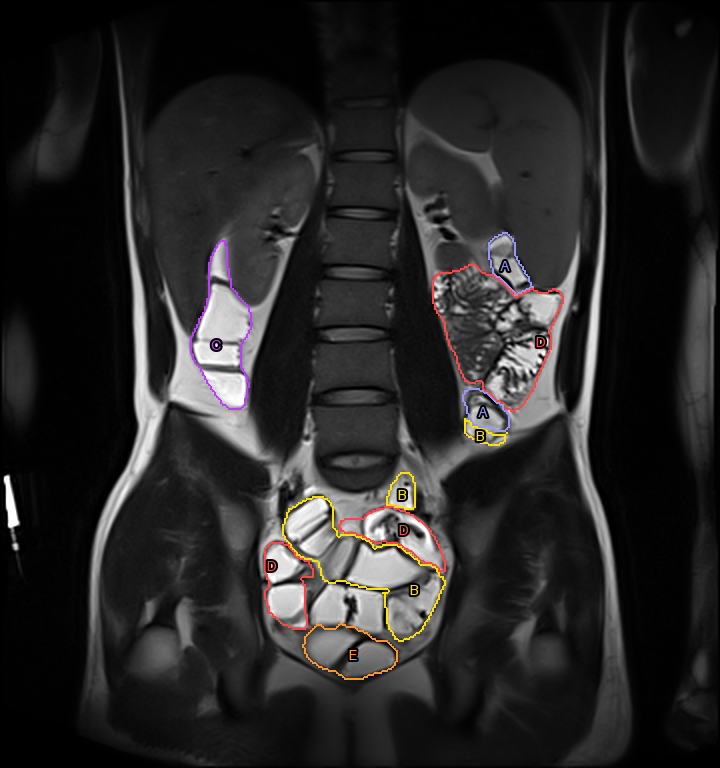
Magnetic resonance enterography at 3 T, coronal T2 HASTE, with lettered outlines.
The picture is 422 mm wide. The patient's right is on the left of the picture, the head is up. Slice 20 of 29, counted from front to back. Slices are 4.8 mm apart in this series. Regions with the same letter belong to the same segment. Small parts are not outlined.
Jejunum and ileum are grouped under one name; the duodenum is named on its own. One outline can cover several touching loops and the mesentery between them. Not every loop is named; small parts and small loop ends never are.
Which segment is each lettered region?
A: descending colon
B: sigmoid colon
C: ascending colon
D: small intestine
E: rectum